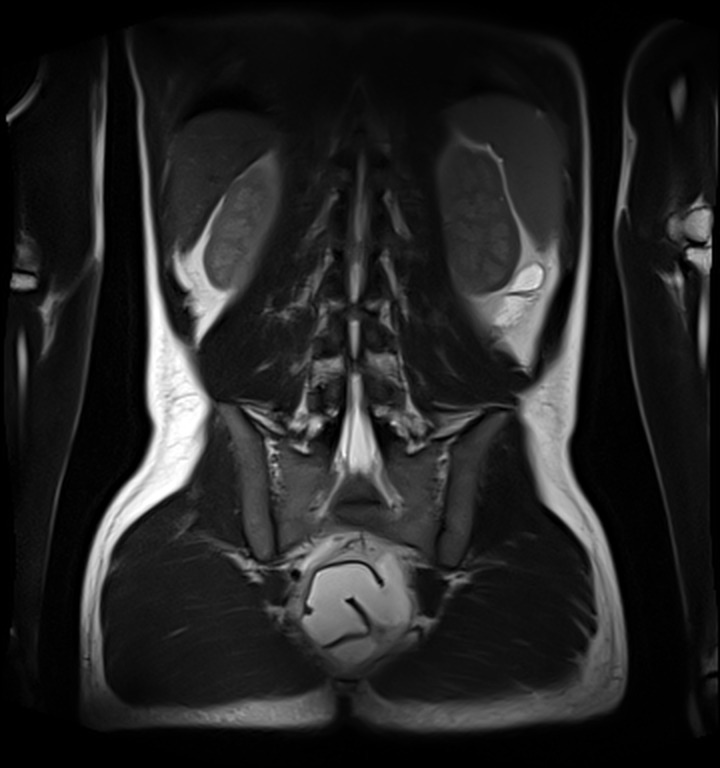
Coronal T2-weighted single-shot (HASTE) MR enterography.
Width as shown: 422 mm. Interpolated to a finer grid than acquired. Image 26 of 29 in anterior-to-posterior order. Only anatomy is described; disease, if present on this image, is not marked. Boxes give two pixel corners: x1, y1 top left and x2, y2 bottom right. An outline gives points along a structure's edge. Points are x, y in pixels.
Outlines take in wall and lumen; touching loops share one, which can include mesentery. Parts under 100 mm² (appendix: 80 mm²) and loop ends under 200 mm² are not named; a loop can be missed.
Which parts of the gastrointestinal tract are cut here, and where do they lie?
Seen on this image: the descending colon on the patient's left, the sigmoid colon and the rectum.
The descending colon occupies outline 530,262 543,266 543,287 525,313 511,323 500,323 498,314 502,296 514,274.
The sigmoid colon occupies box x1=372 y1=554 x2=411 y2=631.
The rectum is seen at box x1=300 y1=560 x2=379 y2=667.